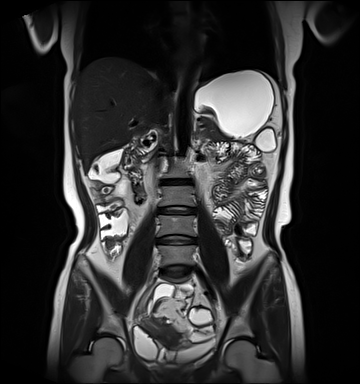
Bowel MRI (enterography), T2-weighted, coronal plane.
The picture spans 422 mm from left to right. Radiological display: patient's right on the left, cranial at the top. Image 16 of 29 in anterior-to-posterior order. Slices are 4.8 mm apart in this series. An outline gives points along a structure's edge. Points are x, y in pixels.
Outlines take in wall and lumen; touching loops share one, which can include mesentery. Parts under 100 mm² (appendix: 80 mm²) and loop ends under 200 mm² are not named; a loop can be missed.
The slice passes through the stomach, the duodenum on the right side, the jejunum/ileum on both sides, the cecum on the right side, the ascending colon on the right side, the transverse colon on both sides, the descending colon on the left side and the sigmoid colon.
The stomach lies at outline 236,68 253,69 262,72 270,80 274,90 274,106 269,119 249,138 235,139 228,136 218,128 212,115 198,114 192,108 194,91 221,74.
The duodenum lies at outline 150,129 156,130 157,143 141,157 140,166 147,199 142,205 137,205 133,200 132,186 123,169 123,147 132,140 133,136 143,135.
The jejunum/ileum appears in 3 parts: outline 212,324 216,327 214,346 204,356 186,365 161,365 155,362 145,362 133,349 131,328 134,325 143,327 160,349 165,345 176,351 180,343 188,336 191,328 199,329 202,326; outline 161,282 191,285 194,295 185,317 182,318 175,310 185,305 185,299 181,299 179,297 174,298 166,296 157,307 153,316 146,313 145,303 154,287; outline 202,139 251,142 264,159 269,191 260,218 259,227 256,235 252,236 245,233 240,223 233,225 233,231 237,235 236,252 234,254 231,253 231,250 218,234 212,216 215,204 210,200 208,195 210,184 219,179 221,172 232,162 229,157 225,161 213,164 199,148 199,143.
The cecum occupies outline 106,237 122,242 122,251 116,260 109,261 101,251 101,243.
The ascending colon occupies outline 121,147 123,149 123,153 117,169 122,173 122,175 115,183 110,196 123,197 124,205 130,213 129,233 123,240 106,236 99,241 99,223 95,203 88,188 87,173 92,163 99,156.
The transverse colon appears in 2 parts: outline 122,176 125,176 126,179 129,181 127,194 125,196 113,196 112,192; outline 267,126 271,126 275,130 277,145 271,152 261,152 252,144 252,141 256,134.
The descending colon occupies outline 235,224 241,225 244,233 250,236 253,244 250,259 245,264 236,263 238,256 238,235 234,231.
Sigmoid colon: outline 194,305 203,305 210,309 214,316 213,323 202,325 200,327 194,327 187,317 190,307.